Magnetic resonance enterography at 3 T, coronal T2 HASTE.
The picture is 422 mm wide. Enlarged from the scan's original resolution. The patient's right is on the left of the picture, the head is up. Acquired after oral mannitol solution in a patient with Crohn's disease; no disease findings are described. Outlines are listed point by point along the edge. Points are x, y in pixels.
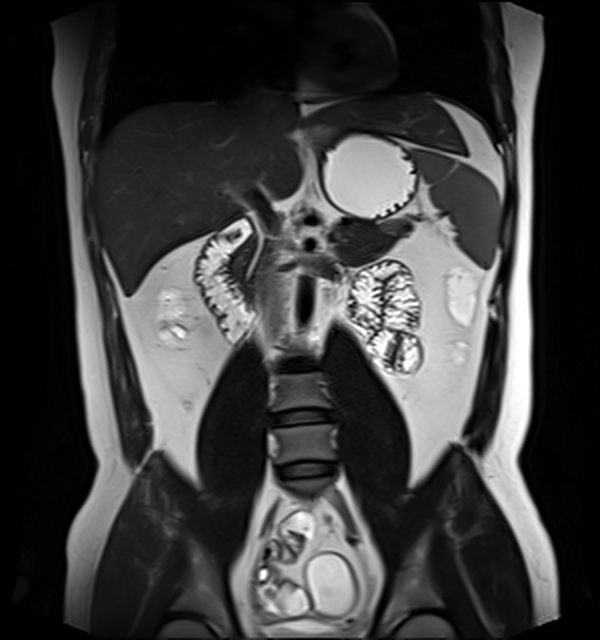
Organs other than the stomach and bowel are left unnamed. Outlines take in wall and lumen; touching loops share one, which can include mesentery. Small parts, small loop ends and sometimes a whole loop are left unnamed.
Seen on this image: the stomach, the duodenum to the right of the midline, the small bowel on both sides of the midline, the ascending colon to the right of the midline, the descending colon to the left of the midline and the sigmoid colon.
Stomach: outline (352, 130) (383, 134) (407, 148) (415, 160) (419, 174) (417, 193) (403, 209) (389, 217) (362, 221) (344, 215) (326, 201) (320, 189) (318, 156) (322, 148).
The duodenum is seen at outline (238, 214) (247, 214) (257, 233) (233, 256) (229, 267) (259, 315) (253, 329) (241, 341) (230, 343) (220, 333) (214, 316) (204, 305) (200, 290) (192, 281) (192, 270) (206, 240).
The small bowel appears in 2 parts: outline (294, 510) (307, 510) (313, 514) (313, 537) (305, 544) (295, 563) (277, 567) (284, 578) (293, 580) (305, 590) (309, 598) (309, 613) (301, 619) (278, 619) (252, 601) (252, 568) (260, 546) (276, 533) (278, 522); outline (384, 258) (399, 260) (411, 270) (413, 287) (421, 300) (421, 317) (413, 333) (423, 346) (423, 363) (409, 375) (386, 373) (376, 367) (346, 315) (350, 270).
Ascending colon: outline (164, 290) (179, 292) (183, 317) (175, 323) (185, 328) (185, 337) (181, 339) (174, 337) (171, 341) (160, 341) (158, 337) (156, 318) (160, 309) (160, 294).
Descending colon, 2 separate parts: outline (452, 266) (463, 266) (479, 284) (475, 321) (469, 329) (458, 327) (446, 309) (446, 274); outline (456, 338) (465, 338) (469, 344) (469, 353) (463, 365) (456, 365) (452, 361) (452, 342).
The sigmoid colon lies at outline (328, 550) (339, 552) (349, 560) (359, 584) (359, 599) (355, 607) (337, 619) (316, 615) (310, 609) (310, 598) (304, 589) (304, 566) (308, 558).